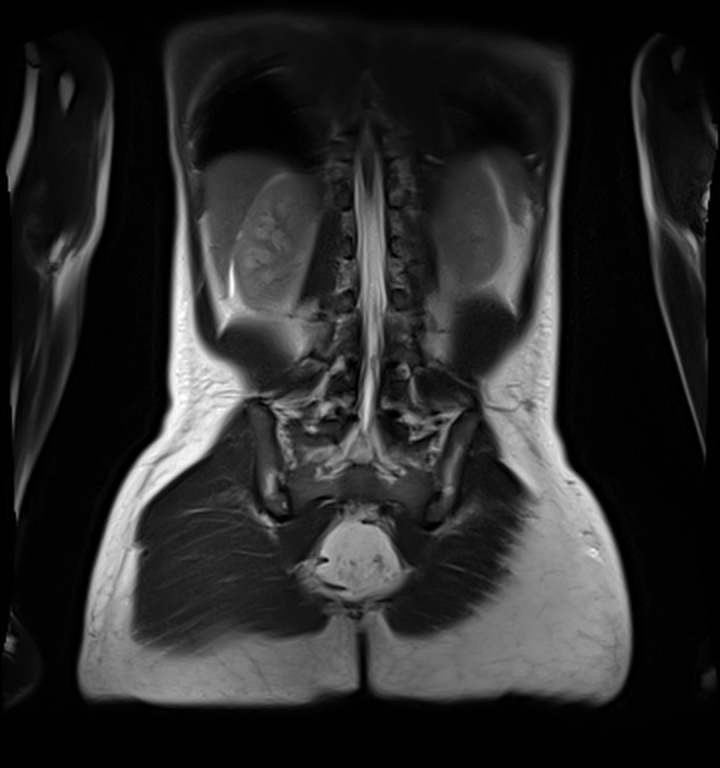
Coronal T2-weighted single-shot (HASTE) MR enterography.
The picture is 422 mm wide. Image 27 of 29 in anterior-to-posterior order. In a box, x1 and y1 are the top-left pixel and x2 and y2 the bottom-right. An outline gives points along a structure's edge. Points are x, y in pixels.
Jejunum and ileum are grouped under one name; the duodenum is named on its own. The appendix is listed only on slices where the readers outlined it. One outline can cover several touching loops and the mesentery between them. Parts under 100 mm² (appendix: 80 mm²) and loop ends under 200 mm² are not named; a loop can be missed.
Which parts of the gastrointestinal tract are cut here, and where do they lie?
Seen on this image: the rectum.
The rectum is seen at box x1=314 y1=514 x2=405 y2=601.